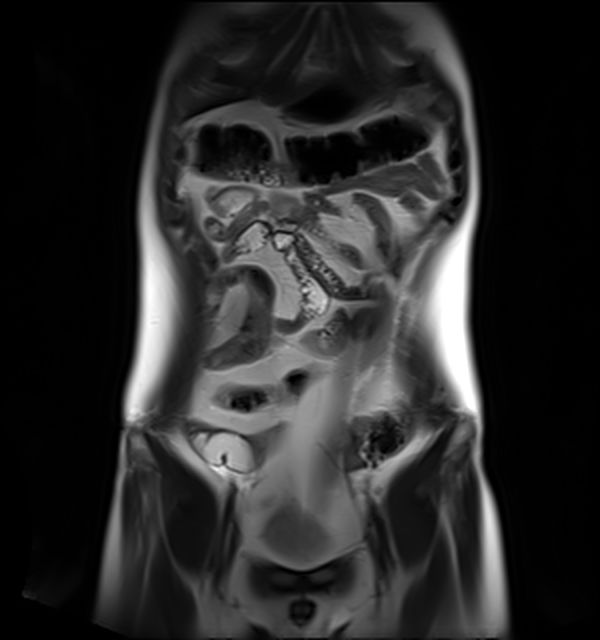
Coronal T2-weighted MRI of the abdomen and pelvis (MR enterography).
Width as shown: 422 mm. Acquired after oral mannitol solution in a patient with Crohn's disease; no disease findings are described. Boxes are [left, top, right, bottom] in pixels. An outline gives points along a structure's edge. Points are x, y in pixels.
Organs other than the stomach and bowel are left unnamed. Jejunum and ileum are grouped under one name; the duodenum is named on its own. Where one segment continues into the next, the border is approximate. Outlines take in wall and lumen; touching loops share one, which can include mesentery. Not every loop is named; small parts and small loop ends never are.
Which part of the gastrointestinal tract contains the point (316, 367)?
Small intestine.
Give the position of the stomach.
Box [284, 76, 373, 123].
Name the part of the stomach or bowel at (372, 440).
Sigmoid colon.
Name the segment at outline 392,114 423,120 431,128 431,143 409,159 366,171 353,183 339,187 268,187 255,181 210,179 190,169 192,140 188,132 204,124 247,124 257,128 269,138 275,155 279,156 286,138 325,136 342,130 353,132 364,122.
Transverse colon.
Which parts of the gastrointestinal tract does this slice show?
Seen on this image: the stomach, the small intestine on both sides of the midline, the transverse colon on both sides of the midline and the sigmoid colon to the left of the midline.